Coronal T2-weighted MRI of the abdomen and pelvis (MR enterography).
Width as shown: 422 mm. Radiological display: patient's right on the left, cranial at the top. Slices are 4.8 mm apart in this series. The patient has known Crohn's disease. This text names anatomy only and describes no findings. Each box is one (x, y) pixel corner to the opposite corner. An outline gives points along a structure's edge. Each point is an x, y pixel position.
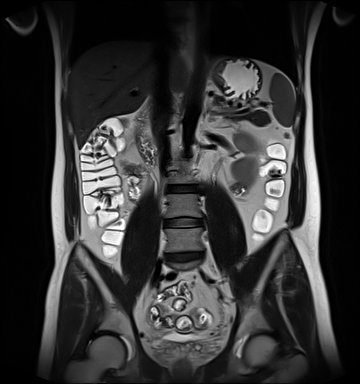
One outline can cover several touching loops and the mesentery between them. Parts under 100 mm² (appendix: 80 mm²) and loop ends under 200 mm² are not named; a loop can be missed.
The stomach occupies box (213, 58) to (262, 100).
The duodenum lies at box (135, 108) to (156, 165).
The small bowel appears in 3 parts: box (123, 163) to (145, 201); box (147, 280) to (192, 333); box (230, 183) to (246, 197).
Ascending colon: box (79, 116) to (126, 257).
The descending colon is seen at outline 274,142 284,145 287,151 287,170 282,176 285,182 285,190 280,198 278,209 273,213 271,229 263,235 262,240 256,241 252,237 254,231 251,222 255,212 264,206 266,196 264,184 267,180 259,174 259,159 265,154 267,145.
Sigmoid colon: box (190, 307) to (213, 330).
The rectum is seen at box (172, 359) to (192, 379).